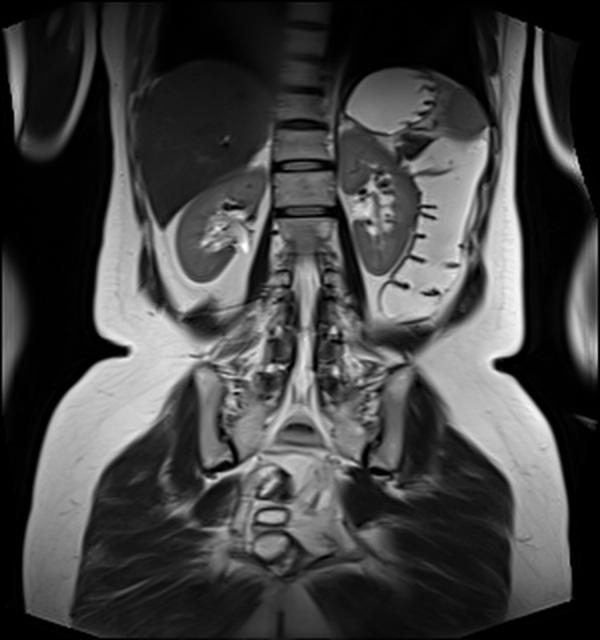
MR enterography, coronal T2-weighted HASTE.
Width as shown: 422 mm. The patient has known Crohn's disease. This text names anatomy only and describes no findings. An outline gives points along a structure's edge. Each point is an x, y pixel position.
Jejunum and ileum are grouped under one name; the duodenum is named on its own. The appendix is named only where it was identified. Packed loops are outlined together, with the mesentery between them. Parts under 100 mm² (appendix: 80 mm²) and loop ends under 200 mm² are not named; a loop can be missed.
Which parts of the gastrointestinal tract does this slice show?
This slice shows the stomach on the left side, the descending colon on the left side, the sigmoid colon and the rectum.
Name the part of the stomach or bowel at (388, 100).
Stomach.
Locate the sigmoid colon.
Outline 264,464 275,464 283,468 291,479 289,483 278,485 258,499 256,486 260,480 256,475 256,468.
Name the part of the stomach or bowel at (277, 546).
Rectum.